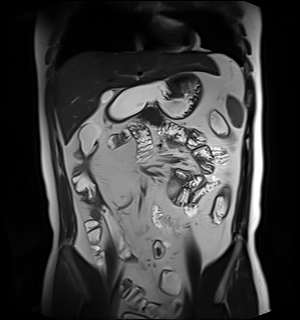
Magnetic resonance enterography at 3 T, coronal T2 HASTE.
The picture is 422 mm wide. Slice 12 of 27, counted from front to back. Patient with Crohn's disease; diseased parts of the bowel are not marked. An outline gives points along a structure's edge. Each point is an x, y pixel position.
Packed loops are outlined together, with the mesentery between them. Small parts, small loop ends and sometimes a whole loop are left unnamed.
Seen on this image: the stomach on both sides of the midline, the small intestine on both sides of the midline, the cecum to the right of the midline, the ascending colon to the right of the midline, the descending colon to the left of the midline and the sigmoid colon.
The stomach occupies outline 185,73 196,75 202,85 201,98 197,106 188,116 181,119 169,118 155,104 148,104 137,114 118,123 109,120 106,116 105,108 107,104 121,90 140,83 147,83 161,79 166,80.
Small intestine, 7 separate parts: outline 91,218 94,218 100,222 101,221 100,225 102,228 102,238 98,244 104,252 103,262 101,264 98,264 97,261 94,258 92,250 87,241 86,234 83,231 84,222 88,221; outline 103,198 120,226 123,240 132,249 132,253 137,258 136,262 123,260 116,254 107,226 102,218 101,212 98,209 98,206 103,202; outline 136,118 149,128 153,142 150,157 143,163 136,161 136,142 133,137 113,149 110,148 107,143 108,137 111,134 120,132 131,120; outline 125,278 130,279 134,285 141,287 145,292 144,297 146,299 159,305 154,316 148,316 130,307 117,294 115,289 116,283; outline 154,204 158,205 162,211 170,217 171,225 159,228 152,222 150,211 152,205; outline 155,237 160,237 163,242 167,241 170,243 165,249 163,256 158,259 154,258 152,252 152,244 155,240; outline 165,120 172,121 186,128 194,128 200,131 206,137 207,145 210,147 220,146 226,150 229,155 229,158 223,168 219,167 216,164 214,166 212,174 219,178 219,184 200,198 197,204 196,213 190,217 184,212 182,207 175,205 169,199 165,193 166,183 169,180 172,169 174,168 188,170 193,174 200,174 201,168 185,146 179,145 169,147 166,138 157,134 158,128.
The cecum occupies outline 90,202 96,202 97,203 96,204 97,209 101,214 100,220 90,216 90,212 89,211 89,203.
The ascending colon is seen at outline 86,123 92,123 101,128 98,146 89,160 89,168 97,183 99,194 102,197 102,202 98,205 96,201 90,201 88,206 87,203 80,199 80,195 74,190 71,181 73,166 76,163 81,164 81,161 73,155 75,150 79,146 77,132.
The descending colon appears in 2 parts: outline 212,109 216,109 224,117 228,125 234,132 235,142 233,145 235,148 233,151 221,138 212,132 207,124 207,118; outline 227,184 230,186 231,189 229,210 221,222 213,223 210,218 210,209 212,207 213,199 217,194 217,192 224,185.
The sigmoid colon lies at outline 163,269 174,270 178,273 182,283 181,291 178,295 173,296 166,294 159,288 159,276.